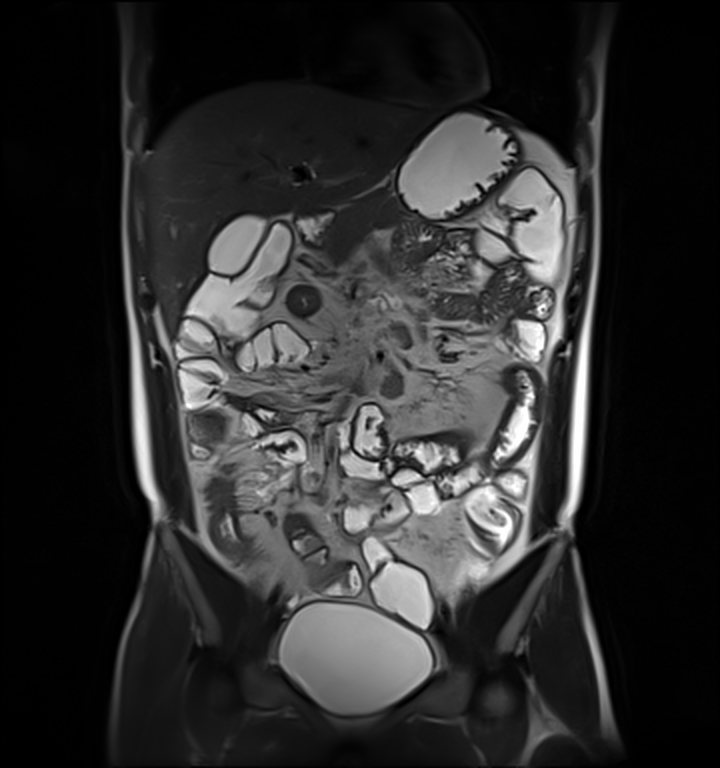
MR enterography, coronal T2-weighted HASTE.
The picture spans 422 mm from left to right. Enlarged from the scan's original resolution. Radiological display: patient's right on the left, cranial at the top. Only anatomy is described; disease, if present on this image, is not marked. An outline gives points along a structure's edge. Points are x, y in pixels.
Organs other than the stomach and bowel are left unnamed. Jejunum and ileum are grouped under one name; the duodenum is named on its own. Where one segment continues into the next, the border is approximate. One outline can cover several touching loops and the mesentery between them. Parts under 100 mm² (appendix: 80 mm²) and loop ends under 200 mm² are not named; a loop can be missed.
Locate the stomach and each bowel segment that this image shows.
Stomach: outline 456,108 481,108 499,116 521,140 523,161 475,211 457,221 432,223 402,205 394,189 394,176 416,140 438,118.
The duodenum lies at outline 300,212 323,216 319,235 305,243 292,223 292,218.
The small bowel lies in 6 separate regions: outline 270,322 287,322 307,340 309,355 303,367 295,371 268,369 253,375 232,371 225,391 232,396 253,396 291,416 291,423 307,438 309,465 321,478 319,489 311,495 278,491 271,499 262,499 256,493 256,474 262,469 264,458 242,433 240,412 226,403 202,407 213,411 186,417 186,412 194,410 182,405 176,383 176,362 209,360 216,347 214,334 247,340; outline 212,478 223,478 233,488 237,529 251,542 251,553 241,563 226,559 208,537 210,512 204,505 204,496; outline 292,510 311,520 329,546 332,560 338,564 351,562 359,568 361,593 357,597 344,599 312,589 306,566 290,549 282,531 282,520; outline 296,284 311,284 321,294 321,307 305,319 292,315 284,305 286,292; outline 404,220 471,228 473,253 459,281 441,284 448,290 479,292 502,266 516,258 530,280 553,288 555,305 547,320 549,339 537,366 543,380 539,427 527,453 517,463 498,471 489,481 474,485 461,497 446,501 439,513 427,517 410,515 399,527 380,533 379,537 375,533 352,537 340,527 340,512 348,504 365,502 370,497 370,484 340,473 330,427 336,420 373,400 385,410 385,431 392,442 444,430 465,430 475,440 471,448 471,455 475,456 488,447 508,401 500,385 500,372 512,358 498,343 498,328 442,321 430,313 421,297 408,291 408,276 398,269 394,259 394,238; outline 390,372 397,372 403,378 403,391 393,399 384,397 380,391.
The ascending colon lies in 2 separate regions: outline 184,320 201,322 213,332 215,347 209,352 209,359 174,359 172,344 180,339 176,330; outline 214,410 219,410 227,418 225,437 215,448 215,453 192,443 184,431 184,416 197,418.
The transverse colon appears in 2 parts: outline 274,220 285,220 291,226 295,247 279,282 277,297 261,312 257,329 247,339 234,339 216,335 201,321 182,321 186,300 202,276 206,272 228,276 241,272; outline 524,166 537,166 547,177 541,187 530,189 513,206 509,243 515,257 502,265 481,289 474,289 468,283 468,264 474,253 472,224 492,205 512,174.
Descending colon, 2 separate parts: outline 508,468 519,468 527,476 525,499 509,500 521,512 519,533 505,553 491,556 491,569 479,583 456,585 454,570 474,543 460,502 468,490 491,482 498,472; outline 546,178 563,194 567,226 565,261 559,279 553,283 534,281 510,243 516,202 530,190 541,188.
The sigmoid colon is seen at outline 368,534 381,538 396,556 419,566 429,576 437,598 437,617 429,631 416,631 372,603 368,593 372,572 362,555 362,538.